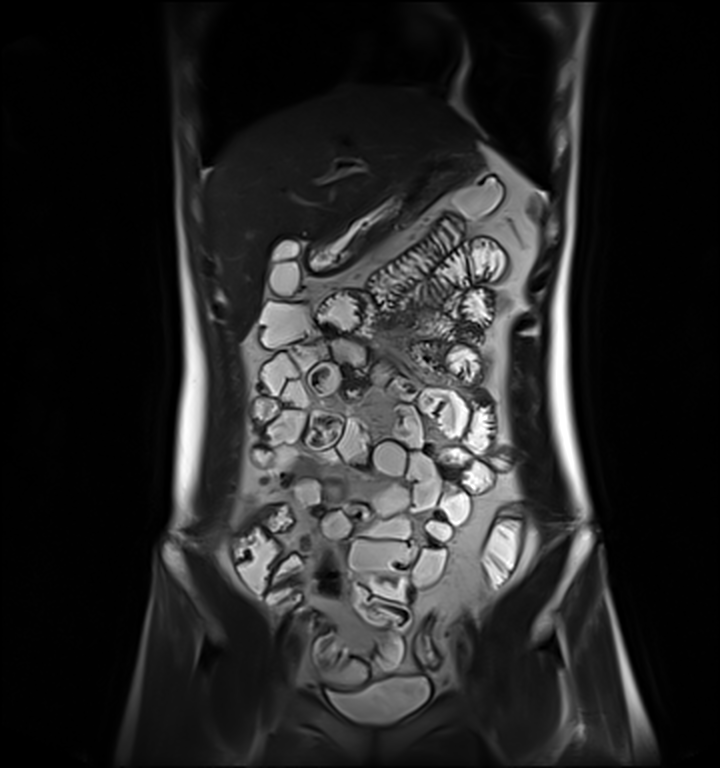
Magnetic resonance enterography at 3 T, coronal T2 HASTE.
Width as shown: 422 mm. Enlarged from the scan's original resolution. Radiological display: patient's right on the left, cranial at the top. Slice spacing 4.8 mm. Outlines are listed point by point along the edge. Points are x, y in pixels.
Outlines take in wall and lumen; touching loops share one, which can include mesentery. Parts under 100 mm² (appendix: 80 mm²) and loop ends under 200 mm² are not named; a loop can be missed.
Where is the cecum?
Outline 250,516 279,542 279,557 267,572 267,591 261,597 252,597 242,587 232,573 228,557 230,534.
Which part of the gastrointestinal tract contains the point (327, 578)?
Small intestine (jejunum and ileum).
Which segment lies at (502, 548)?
Sigmoid colon.
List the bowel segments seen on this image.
The slice passes through the stomach on both sides, the small intestine (jejunum and ileum) on both sides, the cecum on the right side, the transverse colon on both sides and the sigmoid colon on the left side.